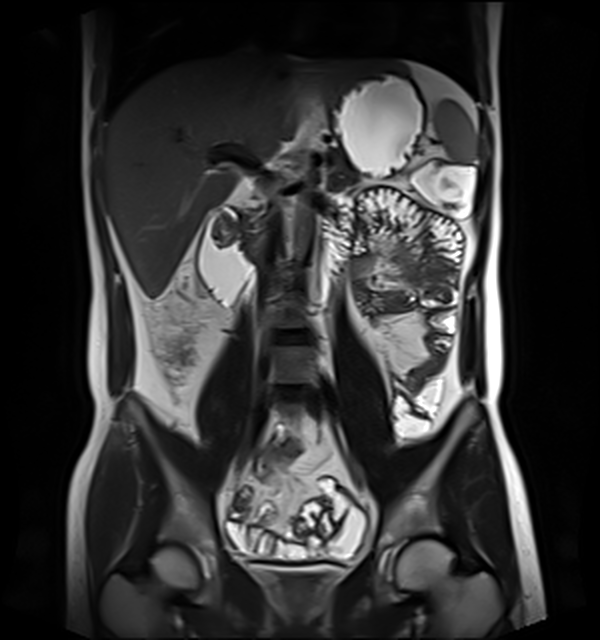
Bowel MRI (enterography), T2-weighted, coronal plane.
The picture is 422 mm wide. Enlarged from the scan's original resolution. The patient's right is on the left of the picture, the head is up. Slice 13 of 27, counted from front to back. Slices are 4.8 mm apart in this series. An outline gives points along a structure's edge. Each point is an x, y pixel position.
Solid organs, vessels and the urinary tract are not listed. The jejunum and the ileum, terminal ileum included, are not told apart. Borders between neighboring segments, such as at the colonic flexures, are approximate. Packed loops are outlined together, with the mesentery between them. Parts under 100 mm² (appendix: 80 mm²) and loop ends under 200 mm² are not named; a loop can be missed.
The slice passes through the stomach on both sides of the midline, the duodenum on both sides of the midline, the small intestine on both sides of the midline, the cecum to the right of the midline, the transverse colon to the left of the midline and the sigmoid colon.
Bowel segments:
- Stomach: outline 222,212 231,214 241,228 241,241 231,249 214,247 208,237 214,220; outline 382,72 407,74 417,82 427,104 427,125 417,142 415,155 399,173 389,179 370,179 348,163 330,131 328,112 350,86
- Duodenum: outline 222,204 251,210 251,217 243,224 243,241 247,255 259,268 253,299 233,309 218,305 208,295 194,269 194,252 202,228, minus the area inside outline 222,212 231,214 241,228 241,241 231,249 214,247 208,237 214,220; outline 342,188 353,190 361,213 351,234 349,255 343,267 330,273 324,267 320,218 325,216 328,222 332,219 332,212 338,207 336,194
- Small intestine: outline 244,484 253,488 247,521 253,522 260,504 269,500 277,510 269,527 276,532 284,531 288,520 296,515 306,500 319,498 333,526 323,540 321,555 294,563 246,555 234,549 226,537 224,520 234,492; outline 376,184 393,186 422,206 449,216 459,224 465,236 457,282 457,329 445,367 439,374 443,380 443,393 437,409 404,397 411,398 412,392 402,378 428,357 422,341 428,329 422,310 384,315 374,327 354,303 348,272 336,273 344,267 350,255 352,234 362,213 354,190
- Cecum: outline 166,348 180,354 189,354 189,371 185,381 179,385 170,383 164,375 160,354
- Transverse colon: outline 430,158 473,164 477,168 475,201 471,208 473,215 452,219 449,213 442,213 410,187 408,174
- Sigmoid colon: outline 280,420 285,422 291,435 295,436 301,446 299,459 283,467 276,467 270,461 269,477 258,479 256,456 264,451 266,442 274,435 276,424; outline 324,474 333,476 347,488 369,514 363,545 347,561 336,561 322,551 324,540 334,529 318,497 322,492 316,480; outline 392,398 409,398 420,406 433,408 431,429 417,439 398,439 392,431